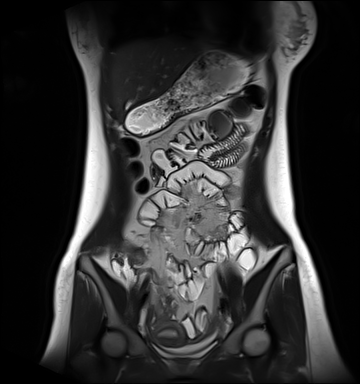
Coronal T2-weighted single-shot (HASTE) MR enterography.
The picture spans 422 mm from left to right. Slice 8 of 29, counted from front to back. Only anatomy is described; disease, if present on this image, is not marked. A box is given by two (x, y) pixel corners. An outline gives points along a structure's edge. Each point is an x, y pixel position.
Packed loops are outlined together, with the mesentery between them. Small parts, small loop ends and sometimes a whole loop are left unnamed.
The slice passes through the stomach on both sides of the midline, the jejunum/ileum on both sides of the midline, the cecum to the right of the midline, the transverse colon on both sides of the midline and the sigmoid colon.
The stomach occupies outline (210, 51) (252, 57) (257, 63) (257, 71) (253, 80) (240, 92) (207, 108) (181, 116) (166, 128) (154, 134) (138, 137) (123, 128) (124, 115) (131, 105) (161, 94) (192, 61).
Jejunum/ileum, 5 separate parts: outline (124, 242) (143, 248) (146, 255) (146, 260) (137, 267) (139, 269) (136, 271) (138, 274) (137, 281) (131, 284) (125, 280) (131, 283) (135, 282) (137, 280) (136, 271) (131, 265) (124, 252) (117, 250); outline (235, 123) (244, 123) (249, 128) (249, 133) (241, 140) (241, 142) (246, 146) (246, 149) (236, 163) (221, 169) (231, 178) (232, 183) (239, 188) (239, 195) (229, 201) (229, 209) (241, 210) (246, 214) (246, 224) (250, 239) (236, 256) (229, 257) (217, 264) (213, 273) (205, 280) (202, 292) (196, 300) (186, 301) (178, 293) (171, 277) (171, 272) (166, 266) (167, 255) (171, 254) (179, 262) (186, 260) (191, 267) (202, 264) (204, 261) (200, 257) (188, 252) (185, 242) (185, 230) (190, 226) (202, 237) (209, 234) (214, 235) (218, 227) (227, 219) (224, 210) (216, 205) (211, 199) (203, 196) (197, 190) (195, 182) (192, 180) (181, 188) (181, 195) (187, 199) (188, 205) (185, 207) (167, 208) (162, 211) (156, 220) (156, 224) (161, 227) (162, 230) (153, 230) (139, 223) (137, 213) (146, 198) (164, 187) (167, 178) (173, 172) (197, 158) (198, 149) (202, 145) (225, 139) (232, 132); box (148, 308)-(158, 325); box (160, 294)-(177, 320); outline (186, 314) (189, 314) (192, 317) (194, 314) (194, 322) (202, 332) (206, 330) (209, 323) (207, 331) (204, 334) (200, 334) (194, 339) (187, 338) (180, 324) (182, 318).
Cecum: outline (112, 250) (118, 252) (121, 251) (127, 257) (130, 265) (136, 274) (135, 281) (131, 282) (126, 280) (113, 272) (110, 265) (110, 253).
Transverse colon, 2 separate parts: box (120, 137)-(140, 157); outline (251, 84) (259, 85) (265, 91) (265, 103) (261, 109) (254, 109) (246, 118) (236, 119) (231, 132) (225, 138) (212, 142) (198, 141) (195, 144) (197, 149) (196, 157) (173, 171) (161, 187) (152, 186) (145, 194) (136, 192) (135, 184) (139, 179) (135, 178) (129, 172) (128, 165) (130, 162) (140, 161) (143, 166) (141, 176) (146, 177) (151, 183) (149, 170) (151, 164) (150, 156) (155, 149) (167, 149) (168, 142) (190, 120) (206, 120) (211, 111) (223, 108) (229, 100) (238, 96).
The sigmoid colon appears in 2 parts: box (195, 306)-(209, 331); box (235, 246)-(258, 275).